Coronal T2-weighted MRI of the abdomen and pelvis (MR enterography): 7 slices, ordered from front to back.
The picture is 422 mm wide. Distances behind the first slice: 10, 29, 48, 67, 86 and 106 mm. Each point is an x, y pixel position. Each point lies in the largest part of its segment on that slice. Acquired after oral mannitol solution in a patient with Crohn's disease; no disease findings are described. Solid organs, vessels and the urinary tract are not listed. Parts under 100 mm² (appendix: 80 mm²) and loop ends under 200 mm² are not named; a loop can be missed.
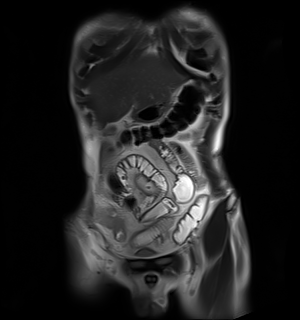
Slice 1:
Stomach (149, 114), small bowel (188, 182), transverse colon (184, 113), sigmoid colon (189, 222).
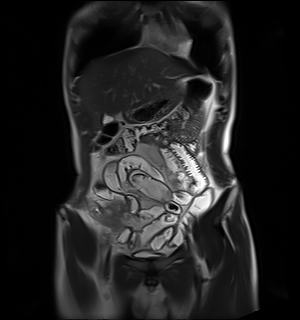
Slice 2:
Stomach (153, 110), small bowel (199, 177), transverse colon (197, 90), sigmoid colon (200, 204).
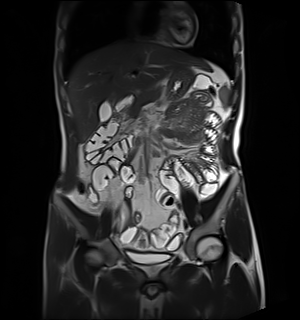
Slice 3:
Stomach (181, 78), duodenum (119, 108), small bowel (212, 176), transverse colon (96, 152), descending colon (206, 190), sigmoid colon (174, 245).
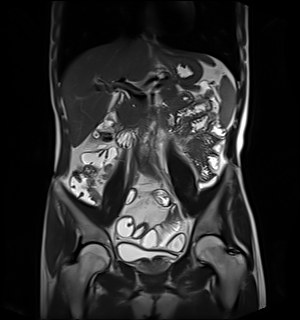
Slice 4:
Stomach (188, 71), duodenum (126, 138), small bowel (218, 131), cecum (78, 182), ascending colon (88, 170), transverse colon (101, 155), descending colon (215, 105), sigmoid colon (176, 244).
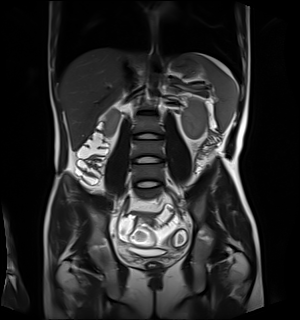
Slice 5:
Stomach (190, 68), small bowel (161, 236), ascending colon (96, 147), descending colon (215, 139), sigmoid colon (143, 237), rectum (152, 266).
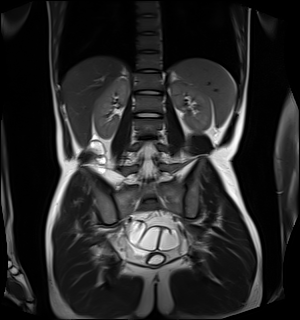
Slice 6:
Ascending colon (96, 146), sigmoid colon (158, 238), rectum (154, 259).
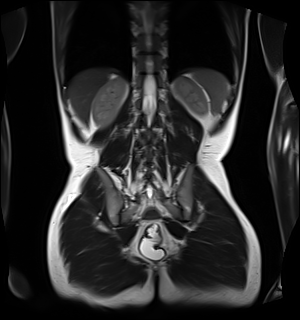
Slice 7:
Rectum (150, 245).
Course from stomach to rectum: stomach on slices 1, 2, 3, 4 and 5; duodenum on slices 3 and 4; small bowel on slices 1, 2, 3, 4 and 5; cecum on slice 4; ascending colon on slices 4, 5 and 6; transverse colon on slices 1, 2, 3 and 4; descending colon on slices 3, 4 and 5; sigmoid colon on slices 1, 2, 3, 4, 5 and 6; rectum on slices 5, 6 and 7.